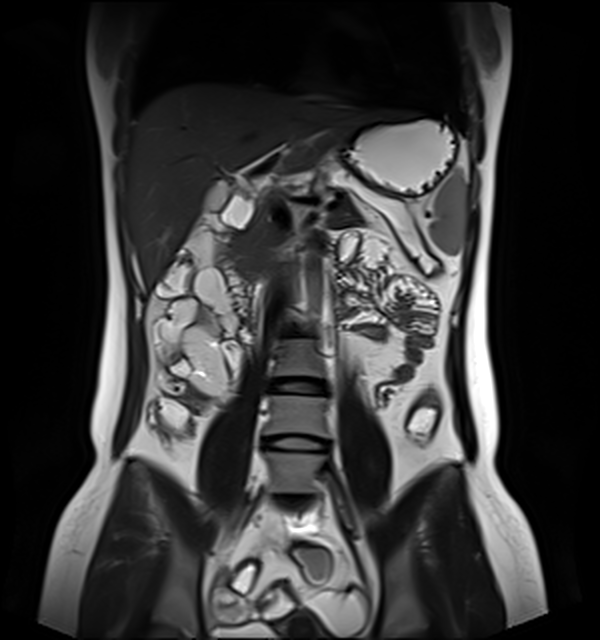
Coronal T2-weighted single-shot (HASTE) MR enterography.
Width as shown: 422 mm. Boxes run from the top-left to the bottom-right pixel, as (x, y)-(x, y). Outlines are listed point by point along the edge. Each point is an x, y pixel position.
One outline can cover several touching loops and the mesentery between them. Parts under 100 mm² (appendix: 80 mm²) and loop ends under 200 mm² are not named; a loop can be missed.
The slice passes through the stomach to the left of the midline, the duodenum on both sides of the midline, the small intestine on both sides of the midline, the appendix to the right of the midline, the ascending colon to the right of the midline, the transverse colon on both sides of the midline, the descending colon to the left of the midline and the sigmoid colon.
The stomach is seen at box (342, 116)-(459, 197).
The duodenum lies in 3 separate regions: outline (224, 254) (229, 254) (250, 280) (263, 278) (270, 266) (281, 266) (284, 262) (291, 262) (296, 256) (299, 263) (295, 264) (295, 271) (284, 273) (279, 279) (267, 284) (259, 317) (246, 321) (234, 313) (230, 305) (228, 284) (216, 263) (216, 258); box (218, 190)-(257, 233); outline (316, 228) (327, 230) (332, 240) (336, 234) (357, 230) (361, 234) (359, 247) (349, 261) (339, 265) (331, 255) (322, 255) (311, 247) (296, 247) (302, 238) (309, 236).
Small intestine, 4 separate parts: outline (202, 268) (215, 268) (221, 272) (229, 292) (229, 305) (240, 320) (247, 322) (251, 343) (243, 350) (237, 377) (230, 379) (218, 345) (220, 328) (217, 315) (206, 309) (203, 321) (190, 327) (179, 338) (195, 364) (195, 373) (189, 379) (204, 394) (213, 396) (215, 405) (211, 411) (193, 416) (193, 433) (172, 435) (164, 429) (158, 409) (154, 374) (160, 366) (154, 351) (154, 320) (162, 313) (168, 298) (192, 293) (190, 284); box (208, 558)-(297, 625); box (284, 510)-(321, 533); outline (368, 230) (387, 240) (389, 261) (398, 274) (413, 276) (431, 288) (441, 302) (435, 345) (425, 352) (425, 359) (415, 370) (415, 377) (404, 383) (391, 396) (387, 407) (381, 409) (374, 405) (374, 388) (376, 384) (389, 380) (392, 370) (406, 361) (406, 332) (390, 323) (387, 341) (378, 343) (359, 333) (338, 329) (336, 313) (338, 292) (334, 276) (340, 264) (349, 262) (358, 251) (362, 241) (360, 232).
Appendix: box (158, 432)-(171, 455).
The ascending colon lies in 2 separate regions: box (144, 400)-(161, 431); outline (160, 278) (173, 282) (185, 295) (172, 295) (165, 301) (158, 299) (154, 293) (154, 284).
The transverse colon lies in 2 separate regions: outline (180, 248) (187, 248) (193, 254) (193, 261) (197, 266) (197, 273) (189, 284) (191, 293) (186, 293) (173, 281) (162, 277); outline (356, 190) (367, 190) (378, 196) (401, 198) (407, 204) (409, 211) (398, 213) (390, 225) (381, 213) (378, 213) (358, 195).
Descending colon, 2 separate parts: outline (402, 212) (411, 212) (427, 245) (443, 262) (445, 269) (439, 277) (424, 277) (402, 253) (388, 225) (391, 226) (394, 218); box (404, 384)-(443, 449).
The sigmoid colon appears in 2 parts: box (286, 538)-(333, 585); box (304, 584)-(373, 639).